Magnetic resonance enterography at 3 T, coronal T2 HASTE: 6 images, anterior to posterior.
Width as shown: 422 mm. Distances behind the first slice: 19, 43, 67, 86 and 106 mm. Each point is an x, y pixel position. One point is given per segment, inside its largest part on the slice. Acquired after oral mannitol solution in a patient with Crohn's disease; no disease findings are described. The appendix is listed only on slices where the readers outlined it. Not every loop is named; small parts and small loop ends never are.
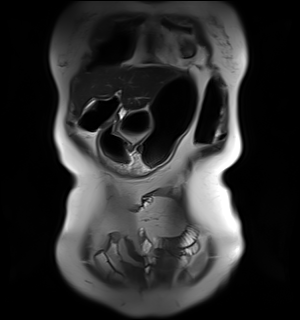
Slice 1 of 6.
Stomach (174, 108), duodenum (121, 113), small intestine (jejunum and ileum) (189, 241), transverse colon (207, 123), sigmoid colon (199, 259).
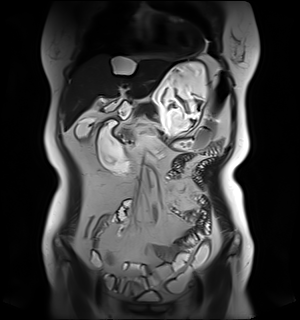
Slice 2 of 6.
Stomach (180, 97), duodenum (125, 109), small intestine (jejunum and ileum) (185, 256), appendix (87, 230), transverse colon (205, 135), sigmoid colon (176, 285).
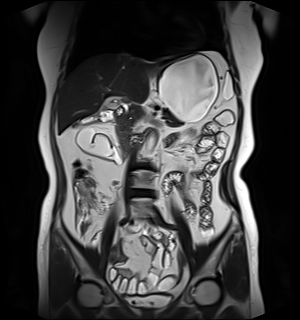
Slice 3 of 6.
Stomach (188, 87), duodenum (133, 139), small intestine (jejunum and ileum) (208, 142), cecum (83, 217), ascending colon (83, 184), transverse colon (98, 145), descending colon (228, 88), sigmoid colon (169, 282).
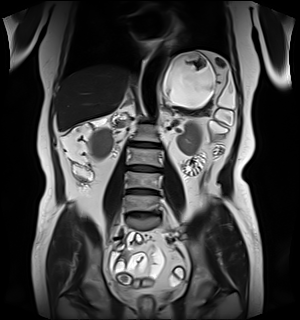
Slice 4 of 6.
Stomach (189, 81), duodenum (119, 115), small intestine (jejunum and ileum) (131, 265), cecum (82, 185), ascending colon (74, 143), descending colon (224, 117), sigmoid colon (132, 281), rectum (146, 303).
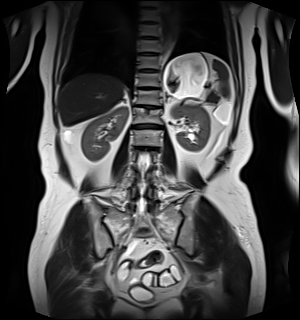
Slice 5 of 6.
Stomach (185, 76), small intestine (jejunum and ileum) (130, 247), descending colon (222, 112), sigmoid colon (171, 276), rectum (140, 293).
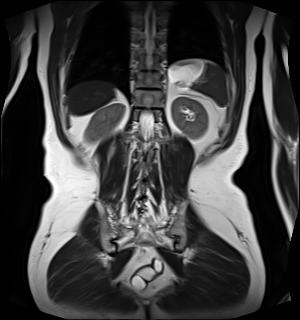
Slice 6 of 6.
Stomach (183, 74), sigmoid colon (156, 262), rectum (144, 275).
Course from stomach to rectum: stomach (slices 1, 2, 3, 4, 5 and 6); duodenum (slices 1, 2, 3 and 4); small intestine (jejunum and ileum) (slices 1, 2, 3, 4 and 5); appendix (slice 2); cecum (slices 3 and 4); ascending colon (slices 3 and 4); transverse colon (slices 1, 2 and 3); descending colon (slices 3, 4 and 5); sigmoid colon (slices 1, 2, 3, 4, 5 and 6); rectum (slices 4, 5 and 6).